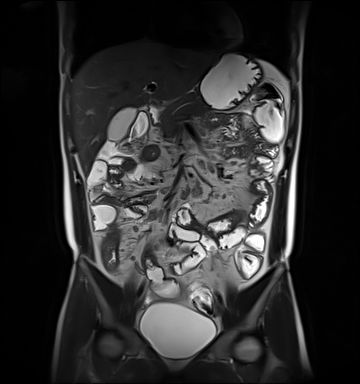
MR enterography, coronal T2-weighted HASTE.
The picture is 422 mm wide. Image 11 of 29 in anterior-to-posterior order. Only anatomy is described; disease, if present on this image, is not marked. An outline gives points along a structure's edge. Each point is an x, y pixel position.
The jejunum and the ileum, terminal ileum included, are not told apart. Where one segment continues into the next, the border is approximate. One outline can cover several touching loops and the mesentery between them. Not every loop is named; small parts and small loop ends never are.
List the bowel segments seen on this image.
Seen on this image: the stomach on the patient's left, the duodenum on the patient's right, the jejunum/ileum on both sides of the midline, the cecum on the patient's right, the ascending colon on the patient's right, the transverse colon on both sides of the midline, the descending colon on the patient's left and the sigmoid colon.
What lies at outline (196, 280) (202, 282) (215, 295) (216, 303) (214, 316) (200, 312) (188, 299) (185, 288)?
Sigmoid colon.
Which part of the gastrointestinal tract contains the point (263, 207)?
Jejunum/ileum.
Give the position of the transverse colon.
Outline (132, 122) (129, 133) (136, 140) (141, 139) (146, 134) (149, 125) (147, 136) (141, 146) (134, 153) (126, 155) (119, 165) (107, 165) (104, 161) (97, 159) (98, 151) (103, 143) (106, 140) (119, 141) (127, 133); outline (264, 82) (271, 83) (275, 87) (275, 89) (258, 96) (251, 103) (249, 101) (249, 97).
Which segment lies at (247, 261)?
Descending colon.
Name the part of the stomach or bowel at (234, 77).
Stomach.